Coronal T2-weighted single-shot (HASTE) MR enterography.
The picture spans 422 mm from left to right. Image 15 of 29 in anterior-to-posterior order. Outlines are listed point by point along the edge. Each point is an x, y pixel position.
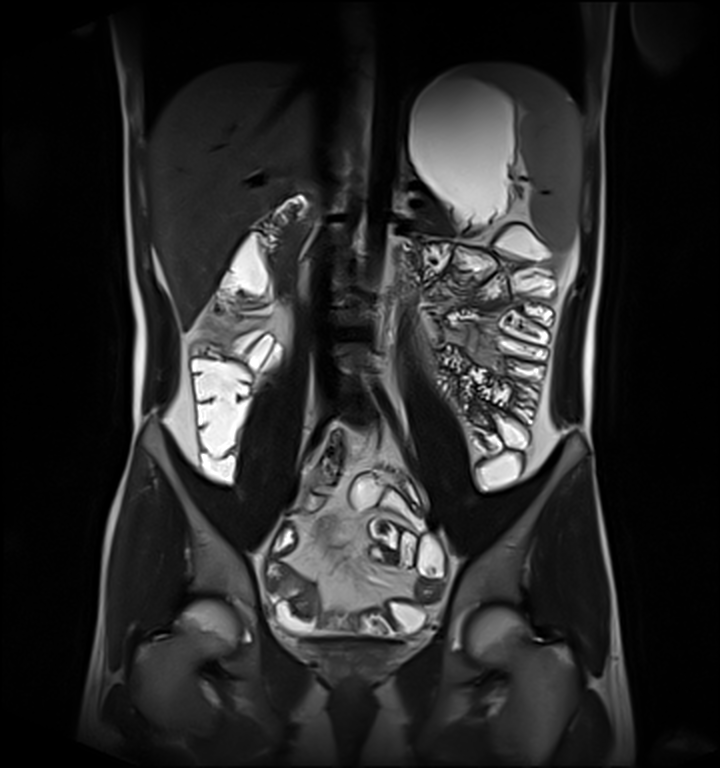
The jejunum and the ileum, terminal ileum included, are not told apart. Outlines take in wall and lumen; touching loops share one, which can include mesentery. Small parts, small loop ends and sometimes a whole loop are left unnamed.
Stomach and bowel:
- Stomach: outline 448,68 465,68 489,78 503,86 517,106 517,159 511,170 515,184 511,205 503,217 475,235 454,231 448,214 428,195 406,159 408,106 432,76
- Duodenum: outline 294,192 303,192 311,198 311,213 303,221 292,223 283,232 279,247 266,257 252,230 278,202; outline 274,286 297,290 297,303 289,323 280,323 272,317; outline 404,240 417,240 421,244 417,263 409,271 398,263 396,255 400,242
- Small bowel: outline 370,518 387,518 406,532 435,536 443,546 447,554 447,583 443,584 443,595 435,598 435,605 419,608 425,623 409,637 389,633 358,635 353,631 294,633 274,613 264,577 266,550 280,520 291,520 301,537 299,545 286,551 279,561 317,584 324,610 359,614 381,608 392,598 409,598 416,591 415,565 384,563 370,553 372,538 366,525; outline 328,512 335,512 341,518 337,535 353,550 353,563 347,569 340,569 334,558 314,541 318,522; outline 424,240 483,246 495,254 506,272 518,262 539,262 553,274 557,282 555,355 537,414 537,433 529,445 510,447 496,435 499,451 480,457 470,445 456,404 434,383 436,360 416,311 420,288 408,277 418,263 420,242, excluding the area inside outline 476,328 483,332 489,347 493,348 493,359 499,366 497,375 487,365 480,365 472,359 468,353 478,351 and outline 446,332 453,332 454,334 465,332 467,334 467,351 463,345 446,339
- Cecum: outline 230,454 237,456 237,467 231,483 222,483 206,477 198,465 200,456 217,460
- Ascending colon: outline 194,340 225,342 229,353 253,372 253,401 239,432 237,449 217,459 198,455 196,445 194,402 186,365
- Transverse colon: outline 250,232 267,258 273,280 271,317 263,327 283,348 279,363 257,373 230,353 234,330 230,320 212,307 222,272; outline 512,220 521,220 541,234 553,246 553,255 547,261 518,261 513,265 500,261 490,249 490,238
- Sigmoid colon: outline 334,428 341,428 349,436 345,463 341,466 341,481 329,490 329,497 311,517 304,517 298,511 298,502 316,475 318,460; outline 360,470 373,472 386,486 393,484 398,490 404,487 398,481 398,474 407,474 421,498 421,521 427,529 416,527 401,515 379,509 352,509 348,503 350,478; outline 500,450 525,450 525,471 517,481 501,489 487,493 480,491 474,483 472,468 480,458 497,454